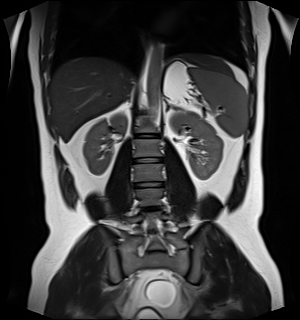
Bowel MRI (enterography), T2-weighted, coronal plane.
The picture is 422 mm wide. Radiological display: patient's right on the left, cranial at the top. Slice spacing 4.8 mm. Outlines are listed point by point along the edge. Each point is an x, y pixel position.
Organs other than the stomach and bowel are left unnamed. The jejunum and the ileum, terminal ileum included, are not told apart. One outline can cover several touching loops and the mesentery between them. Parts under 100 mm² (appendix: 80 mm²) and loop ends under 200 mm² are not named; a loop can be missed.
Seen on this image: the stomach and the rectum.
Stomach: outline (176, 59) (186, 64) (187, 70) (199, 92) (199, 94) (192, 101) (186, 104) (177, 104) (169, 98) (165, 98) (161, 92) (163, 70) (170, 62).
Rectum, 2 separate parts: outline (145, 306) (150, 306) (157, 310) (162, 316) (162, 319) (134, 319) (135, 313); outline (153, 279) (169, 279) (175, 285) (176, 297) (170, 307) (158, 307) (145, 297) (144, 289).